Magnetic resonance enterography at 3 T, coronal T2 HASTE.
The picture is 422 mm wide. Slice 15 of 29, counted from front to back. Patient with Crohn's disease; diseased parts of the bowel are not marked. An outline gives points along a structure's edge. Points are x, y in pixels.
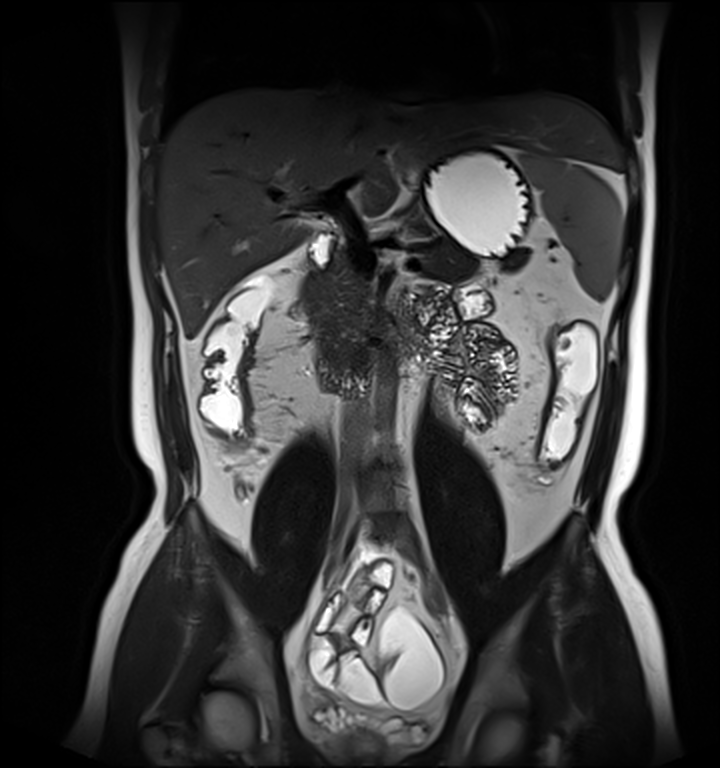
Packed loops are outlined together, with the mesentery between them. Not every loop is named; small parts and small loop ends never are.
Seen on this image: the stomach to the left of the midline, the duodenum on both sides of the midline, the small intestine on both sides of the midline, the appendix to the right of the midline, the cecum to the right of the midline, the ascending colon to the right of the midline, the descending colon to the left of the midline and the sigmoid colon.
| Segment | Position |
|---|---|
| stomach | outline 464,148 501,150 515,162 531,188 535,215 527,235 503,259 484,259 466,251 424,209 420,195 424,168 |
| duodenum | outline 330,228 339,236 333,261 325,271 312,269 304,261 306,246 318,230; outline 316,340 338,360 354,366 375,366 373,387 367,397 344,399 318,387 314,371; outline 432,284 443,284 445,293 435,298 435,309 423,328 415,355 411,361 400,363 388,339 396,321 396,314 388,307 388,302 402,286 411,286 421,296 428,293 |
| small intestine | outline 364,546 375,548 395,566 389,595 375,614 369,643 361,650 385,700 375,707 364,707 320,689 308,673 304,649 318,608 342,587 354,558, excluding the area inside outline 348,600 355,604 359,615 349,624 347,631 342,633 336,631 334,626 346,609; outline 470,280 481,282 493,294 495,311 489,321 517,348 519,356 519,395 483,433 472,433 466,427 451,399 438,399 434,376 412,361 436,309 436,298 446,293 444,284 455,286 |
| appendix | outline 236,472 239,472 242,482 251,486 251,495 245,498 247,505 242,505 234,497 232,482 |
| cecum | outline 242,424 253,430 249,449 243,453 224,451 222,442 210,435 210,432 223,432 |
| ascending colon | outline 252,274 271,278 273,303 263,314 255,342 255,363 247,372 253,402 251,425 242,423 208,433 196,411 196,400 204,385 202,340 210,324 224,311 228,298 |
| descending colon | outline 574,318 593,322 599,332 599,383 573,457 555,472 551,485 540,487 536,483 534,454 552,379 546,334 552,324 565,324 |
| sigmoid colon | outline 394,606 407,608 425,624 447,668 439,693 411,711 400,711 386,703 374,675 378,630 |